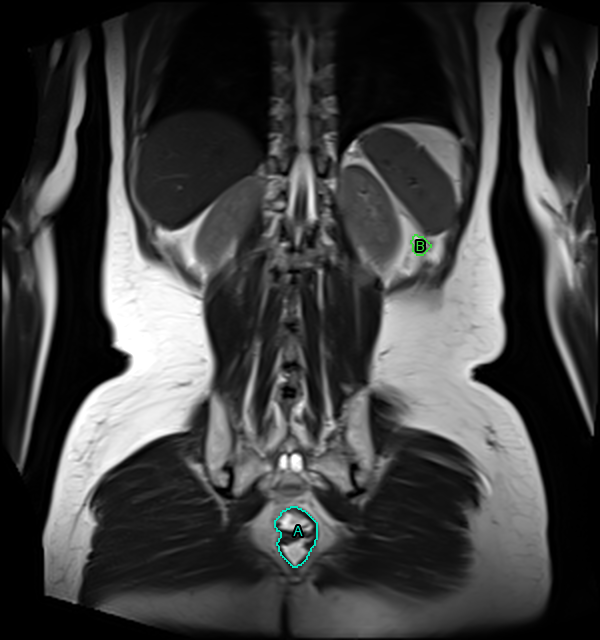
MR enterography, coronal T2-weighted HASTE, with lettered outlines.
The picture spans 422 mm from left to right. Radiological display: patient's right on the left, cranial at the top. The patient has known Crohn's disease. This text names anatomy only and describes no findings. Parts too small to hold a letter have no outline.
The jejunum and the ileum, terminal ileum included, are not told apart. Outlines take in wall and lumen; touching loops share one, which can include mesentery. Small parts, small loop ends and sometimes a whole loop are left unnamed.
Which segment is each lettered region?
A: rectum
B: descending colon